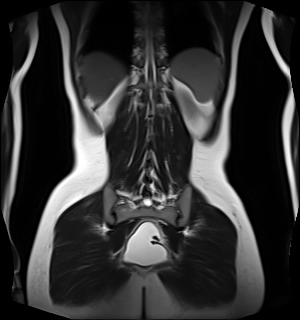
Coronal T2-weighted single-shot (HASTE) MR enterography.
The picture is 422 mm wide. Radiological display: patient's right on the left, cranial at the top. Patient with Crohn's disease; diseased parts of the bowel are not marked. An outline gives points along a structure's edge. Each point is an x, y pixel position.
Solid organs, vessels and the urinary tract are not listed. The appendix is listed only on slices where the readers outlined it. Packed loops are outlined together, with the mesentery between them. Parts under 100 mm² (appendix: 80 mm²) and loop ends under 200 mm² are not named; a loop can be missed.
The slice passes through the rectum.
The rectum occupies outline 145,221 147,221 150,226 158,228 158,235 160,237 159,242 167,249 168,253 167,259 164,262 142,267 123,261 123,253 130,235 140,223.